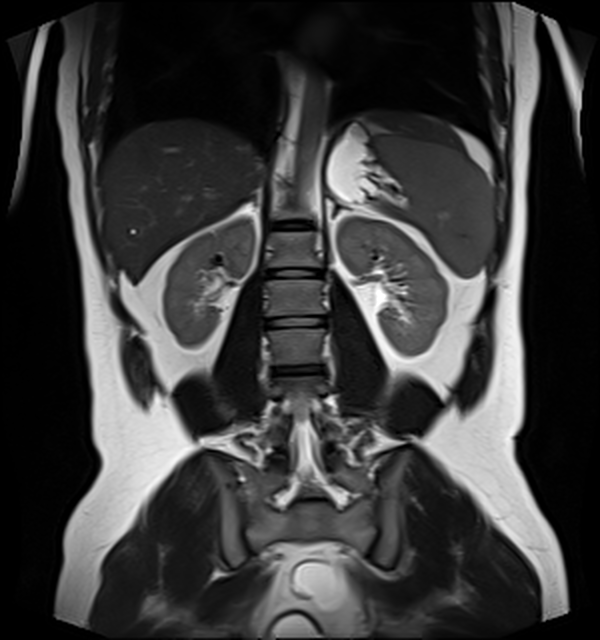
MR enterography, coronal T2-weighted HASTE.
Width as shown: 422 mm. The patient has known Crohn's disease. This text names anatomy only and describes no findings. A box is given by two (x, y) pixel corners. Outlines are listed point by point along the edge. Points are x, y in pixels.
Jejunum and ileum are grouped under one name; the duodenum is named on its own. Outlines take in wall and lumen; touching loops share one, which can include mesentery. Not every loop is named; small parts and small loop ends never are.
Seen on this image: the stomach and the rectum.
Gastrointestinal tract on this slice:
- Stomach: box (322, 122)-(389, 203)
- Rectum: box (266, 608)-(325, 639); box (290, 558)-(347, 613)